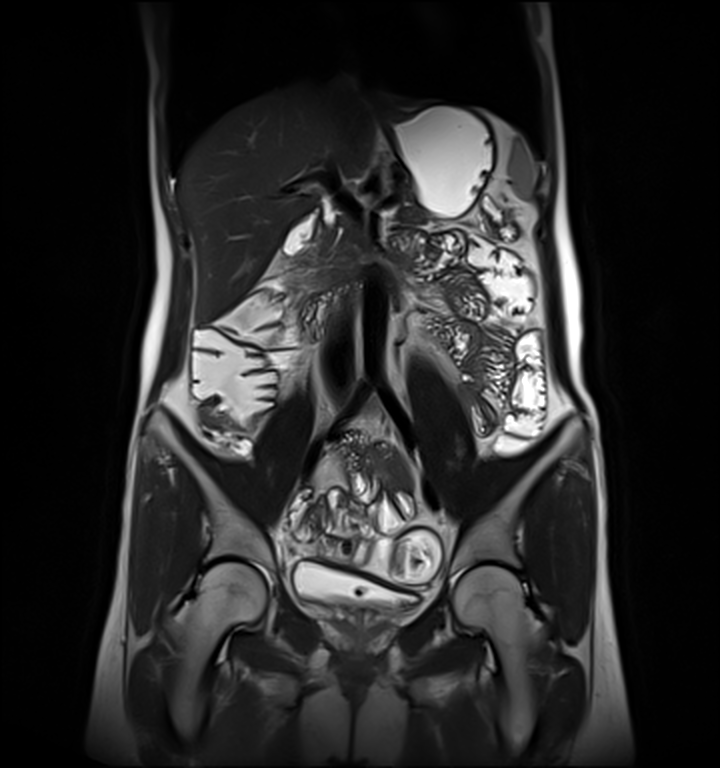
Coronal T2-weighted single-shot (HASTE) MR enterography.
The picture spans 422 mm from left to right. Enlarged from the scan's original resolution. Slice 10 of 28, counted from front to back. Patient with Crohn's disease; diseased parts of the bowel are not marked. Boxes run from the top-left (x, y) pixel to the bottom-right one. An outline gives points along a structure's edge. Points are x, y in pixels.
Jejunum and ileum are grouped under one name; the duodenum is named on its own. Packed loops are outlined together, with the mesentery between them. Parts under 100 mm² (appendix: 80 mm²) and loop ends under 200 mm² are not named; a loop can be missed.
This slice shows the stomach, the duodenum on both sides of the midline, the jejunum/ileum on both sides of the midline, the cecum to the right of the midline, the ascending colon to the right of the midline, the transverse colon on both sides of the midline, the descending colon to the left of the midline and the sigmoid colon.
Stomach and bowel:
- Stomach: box (386, 104) to (497, 221)
- Duodenum: outline 316,206 323,206 323,221 317,224 313,239 297,255 286,257 280,251 284,234 298,218; outline 292,272 299,274 308,292 319,292 340,282 361,282 361,287 352,289 323,324 323,333 317,341 308,341 300,329 288,281; box (380, 228) to (419, 261)
- Jejunum/ileum: outline 200,424 206,428 227,430 232,434 249,438 249,441 253,442 251,455 236,455 229,447 204,437 200,431; outline 346,430 359,430 368,444 387,442 399,452 413,478 417,513 387,537 330,535 321,549 298,543 286,523 288,504 304,484 313,486 316,494 330,486 346,487 344,456 338,449 338,440; outline 450,228 461,228 467,234 467,247 463,254 463,261 465,262 465,267 475,274 477,283 487,294 491,317 498,322 523,322 524,332 526,330 537,330 539,332 541,351 532,349 538,345 535,331 524,333 517,342 517,357 521,365 513,378 513,383 509,390 507,409 499,416 499,423 493,430 493,433 490,433 487,437 478,437 474,433 470,423 468,404 460,393 458,370 446,355 446,352 436,343 436,340 422,327 422,316 420,315 422,310 431,308 436,312 448,311 448,306 444,301 444,290 439,283 420,283 412,275 412,260 418,253 418,246 420,245 420,234 416,230 435,232 436,230 449,230
- Cecum: outline 212,394 227,404 235,421 243,424 243,431 214,429 200,421 198,408 202,400
- Ascending colon: outline 214,322 230,338 261,346 269,363 279,372 277,401 253,427 240,423 215,393 204,395 199,401 188,393 190,332
- Transverse colon: outline 266,276 287,278 291,307 285,321 299,332 297,353 291,365 281,371 270,363 261,345 230,337 216,321 222,306 237,306; outline 486,194 509,212 519,226 519,237 506,241 505,247 523,258 535,278 533,307 525,323 492,317 488,294 464,261 466,232 482,223 480,200
- Descending colon: outline 528,332 535,332 537,345 531,349 541,352 543,358 547,417 543,418 543,429 525,449 498,455 492,449 492,442 502,431 504,414 510,411 510,390 522,365 518,357 518,342
- Sigmoid colon: box (320, 524) to (445, 589)